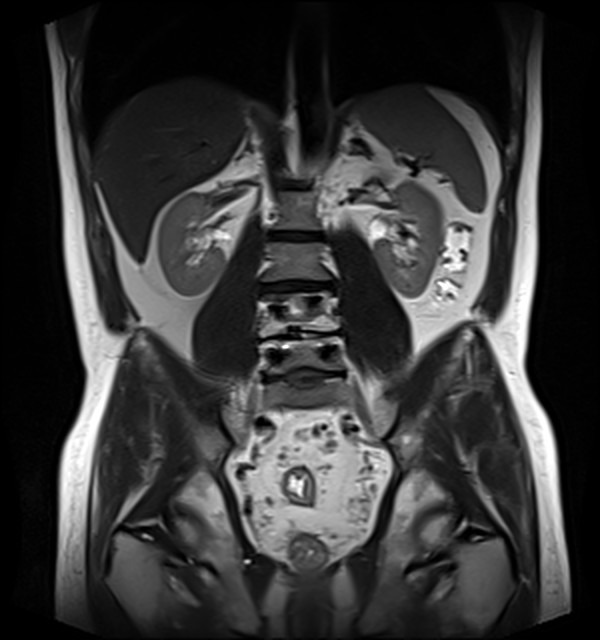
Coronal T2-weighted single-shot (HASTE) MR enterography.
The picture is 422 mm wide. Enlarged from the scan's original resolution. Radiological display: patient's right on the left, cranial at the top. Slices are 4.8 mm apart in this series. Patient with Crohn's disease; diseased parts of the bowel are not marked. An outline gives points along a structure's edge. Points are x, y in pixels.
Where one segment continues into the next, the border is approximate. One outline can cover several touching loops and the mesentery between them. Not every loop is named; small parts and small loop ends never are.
This slice shows the descending colon to the left of the midline, the sigmoid colon and the rectum.
{"descending colon": "outline (452, 220) (461, 220) (473, 228) (471, 247) (465, 271) (455, 276) (461, 286) (459, 295) (451, 303) (436, 307) (436, 280) (446, 275) (440, 257) (442, 240) (444, 230)", "sigmoid colon": "outline (300, 464) (307, 466) (315, 478) (315, 503) (294, 505) (284, 497) (280, 489) (282, 474) (288, 468)", "rectum": "outline (298, 530) (321, 534) (327, 548) (323, 565) (309, 575) (300, 573) (286, 557) (288, 542)"}